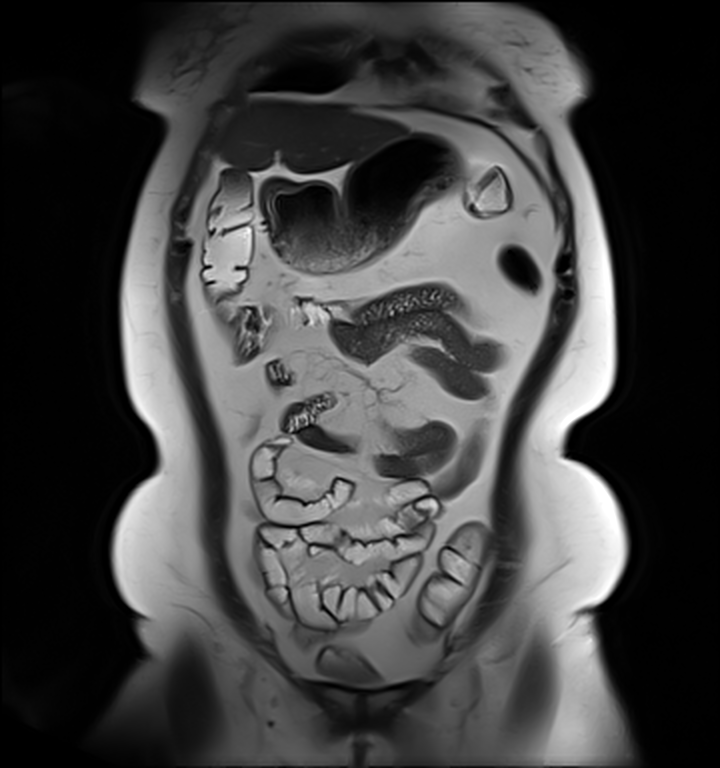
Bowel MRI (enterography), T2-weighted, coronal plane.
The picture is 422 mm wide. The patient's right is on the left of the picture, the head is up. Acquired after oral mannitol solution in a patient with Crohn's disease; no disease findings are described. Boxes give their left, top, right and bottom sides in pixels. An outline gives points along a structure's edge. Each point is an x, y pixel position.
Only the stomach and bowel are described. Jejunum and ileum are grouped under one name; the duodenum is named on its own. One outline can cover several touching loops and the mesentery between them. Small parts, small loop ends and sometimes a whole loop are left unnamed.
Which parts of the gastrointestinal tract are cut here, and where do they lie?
The slice passes through the stomach on both sides of the midline, the small bowel on both sides of the midline, the transverse colon on both sides of the midline, the descending colon to the left of the midline and the sigmoid colon to the left of the midline.
The stomach lies at outline (414, 130) (445, 136) (461, 156) (463, 173) (449, 193) (423, 208) (413, 229) (381, 255) (345, 273) (308, 275) (276, 259) (258, 217) (256, 188) (264, 176) (317, 178) (339, 190) (346, 168) (388, 138).
Small bowel, 3 separate parts: outline (318, 392) (335, 394) (339, 403) (318, 413) (315, 421) (328, 434) (353, 444) (357, 451) (316, 451) (294, 439) (277, 458) (275, 479) (281, 482) (284, 494) (306, 502) (317, 500) (334, 476) (355, 482) (353, 495) (325, 519) (341, 524) (360, 538) (372, 531) (380, 514) (392, 509) (382, 503) (382, 490) (398, 480) (380, 477) (372, 469) (378, 452) (398, 453) (398, 446) (386, 433) (388, 426) (417, 428) (428, 420) (447, 420) (455, 426) (461, 446) (466, 432) (476, 422) (487, 420) (491, 441) (477, 479) (455, 499) (445, 500) (449, 515) (437, 520) (437, 537) (425, 554) (421, 573) (401, 601) (376, 615) (369, 625) (324, 639) (313, 649) (302, 651) (292, 637) (294, 622) (268, 603) (262, 572) (252, 557) (254, 526) (270, 520) (254, 501) (248, 460) (258, 444) (280, 435) (278, 420) (290, 402) (303, 402), excluding the area inside outline (418, 474) (433, 474) (435, 477) (431, 480) (431, 483) (428, 483) (428, 480) (423, 475) (418, 475) and outline (298, 538) (303, 542) (308, 560) (317, 560) (329, 552) (352, 568) (363, 568) (366, 562) (383, 556) (387, 569) (370, 573) (363, 585) (344, 585) (338, 581) (337, 573) (330, 573) (317, 581) (310, 577) (300, 583) (300, 578) (306, 575) (306, 568) (288, 571) (280, 559) (280, 550) (295, 546); box left=262, top=358, right=295, bottom=389; outline (430, 282) (449, 282) (467, 298) (471, 313) (467, 317) (451, 314) (462, 328) (472, 336) (493, 338) (503, 344) (507, 354) (503, 367) (477, 374) (491, 384) (491, 393) (481, 399) (460, 401) (452, 397) (427, 369) (408, 359) (406, 352) (410, 348) (442, 347) (427, 335) (412, 337) (371, 365) (354, 363) (340, 355) (328, 337) (330, 318) (341, 318) (350, 326) (357, 326) (360, 320) (354, 308) (386, 292).
The transverse colon appears in 3 parts: outline (224, 166) (239, 168) (255, 184) (255, 251) (249, 279) (237, 294) (237, 301) (255, 302) (264, 310) (273, 308) (263, 353) (243, 365) (232, 363) (232, 334) (218, 321) (198, 285) (206, 208); box left=282, top=296, right=361, bottom=329; box left=462, top=166, right=513, bottom=219.
The descending colon occupies box left=498, top=244, right=539, bottom=295.
The sigmoid colon lies at outline (462, 522) (481, 522) (491, 530) (489, 559) (477, 576) (467, 605) (447, 624) (447, 629) (429, 645) (414, 645) (408, 626) (418, 609) (416, 594) (428, 576) (436, 573) (438, 550) (446, 547) (446, 538).